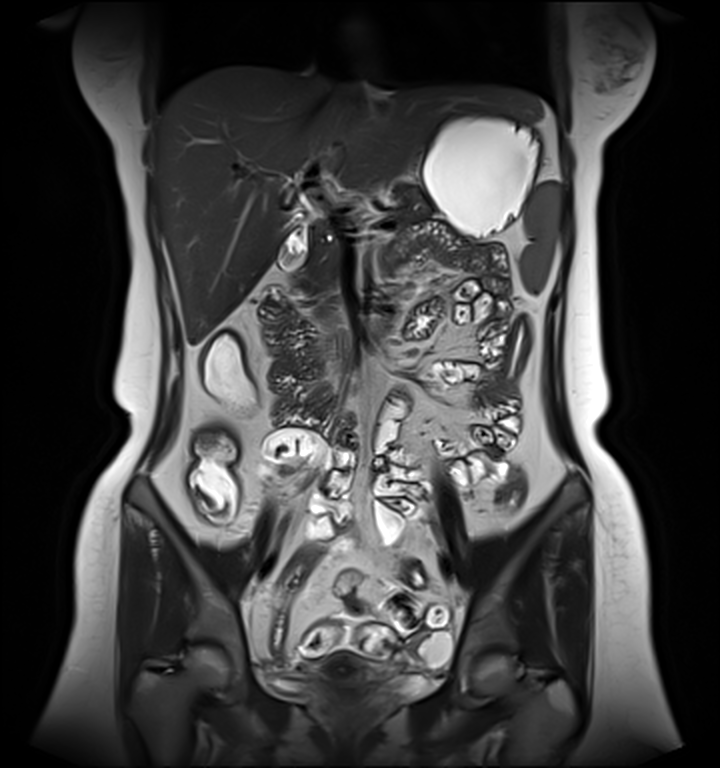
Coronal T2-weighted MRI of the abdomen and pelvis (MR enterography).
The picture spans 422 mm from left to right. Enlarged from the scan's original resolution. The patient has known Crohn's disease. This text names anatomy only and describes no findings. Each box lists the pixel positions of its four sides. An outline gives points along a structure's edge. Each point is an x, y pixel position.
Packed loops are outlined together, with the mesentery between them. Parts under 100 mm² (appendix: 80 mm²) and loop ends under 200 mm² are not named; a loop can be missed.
Seen on this image: the stomach on the left side, the duodenum on both sides, the jejunum/ileum on both sides, the ascending colon on the right side, the transverse colon on both sides and the sigmoid colon on both sides.
Stomach: box left=420, top=112, right=545, bottom=239.
Duodenum, 3 separate parts: box left=276, top=222, right=313, bottom=273; box left=316, top=328, right=349, bottom=367; box left=378, top=222, right=427, bottom=279.
The jejunum/ileum lies in 5 separate regions: outline (268, 284) (281, 284) (297, 311) (317, 330) (315, 347) (330, 368) (339, 368) (333, 377) (327, 378) (339, 396) (339, 405) (357, 414) (353, 429) (359, 436) (361, 457) (353, 478) (353, 511) (347, 518) (353, 527) (335, 541) (312, 541) (306, 537) (306, 520) (314, 517) (306, 502) (326, 474) (307, 463) (268, 465) (260, 455) (262, 438) (272, 429) (270, 406) (278, 399) (266, 381) (266, 370) (274, 356) (268, 357) (262, 349) (260, 322) (256, 319) (256, 308) (266, 297) (264, 288); outline (346, 566) (355, 566) (369, 576) (359, 586) (359, 597) (366, 602) (377, 604) (384, 599) (386, 590) (378, 583) (380, 578) (401, 580) (424, 604) (445, 602) (455, 612) (455, 619) (445, 628) (453, 636) (449, 661) (441, 669) (428, 669) (364, 659) (342, 649) (323, 661) (298, 661) (290, 669) (288, 662) (294, 657) (294, 646) (302, 639) (302, 632) (320, 618) (344, 609) (332, 591) (332, 580); outline (392, 386) (407, 390) (413, 411) (401, 420) (399, 437) (391, 445) (419, 458) (417, 463) (433, 493) (429, 501) (417, 502) (417, 513) (405, 520) (397, 543) (388, 547) (380, 543) (380, 534) (372, 525) (374, 494) (368, 489) (368, 462) (376, 455) (372, 451) (372, 422); box left=402, top=296, right=443, bottom=343; outline (424, 220) (447, 222) (468, 242) (501, 242) (511, 260) (513, 307) (505, 314) (509, 339) (499, 357) (503, 364) (501, 375) (519, 386) (523, 429) (517, 447) (503, 456) (511, 462) (503, 485) (493, 477) (478, 481) (473, 487) (454, 483) (446, 475) (448, 462) (430, 447) (434, 438) (443, 438) (451, 440) (462, 452) (471, 452) (478, 444) (470, 437) (468, 426) (487, 426) (492, 422) (472, 407) (472, 392) (478, 387) (475, 383) (454, 383) (447, 393) (442, 393) (435, 381) (424, 377) (432, 362) (440, 358) (484, 363) (476, 343) (478, 326) (456, 325) (450, 319) (452, 288) (474, 274) (459, 265) (444, 265) (434, 255) (422, 225).
Ascending colon: box left=184, top=420, right=243, bottom=513.
Transverse colon, 2 separate parts: box left=198, top=326, right=259, bottom=417; box left=502, top=312, right=533, bottom=381.
The sigmoid colon lies in 3 separate regions: outline (304, 542) (323, 546) (325, 557) (293, 596) (293, 603) (289, 606) (285, 655) (274, 657) (268, 651) (274, 611) (272, 584) (280, 568); box left=396, top=554, right=429, bottom=593; outline (512, 462) (527, 474) (527, 495) (523, 505) (515, 511) (509, 507) (496, 509) (494, 492) (508, 481).